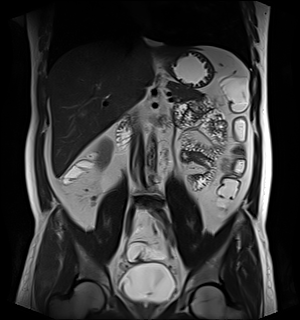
Bowel MRI (enterography), T2-weighted, coronal plane.
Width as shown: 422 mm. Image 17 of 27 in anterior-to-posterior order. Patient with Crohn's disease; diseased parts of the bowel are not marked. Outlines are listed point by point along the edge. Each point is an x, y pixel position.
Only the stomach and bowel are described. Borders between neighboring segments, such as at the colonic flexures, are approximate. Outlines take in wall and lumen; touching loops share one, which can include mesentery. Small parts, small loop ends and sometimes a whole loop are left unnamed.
This slice shows the stomach to the left of the midline, the duodenum on both sides of the midline, the jejunum/ileum to the left of the midline, the ascending colon to the right of the midline, the descending colon to the left of the midline and the sigmoid colon.
The stomach is seen at outline 191,50 203,54 209,60 215,71 210,82 202,87 195,88 182,84 172,77 166,69 168,63 174,60 182,53.
The duodenum appears in 2 parts: outline 124,115 128,115 129,117 132,135 126,148 120,149 116,145 115,130 120,119; outline 177,102 186,102 188,107 182,118 176,124 173,123 170,129 166,130 161,127 159,119 160,117 165,115 170,116 171,109 173,105.
The jejunum/ileum occupies outline 204,97 210,99 214,103 215,106 223,113 227,122 227,144 223,155 228,158 231,162 227,172 222,171 219,167 215,172 213,180 202,189 195,191 187,180 187,176 190,174 201,174 207,170 202,165 193,161 185,163 180,160 180,151 182,147 180,136 182,131 178,128 177,124 183,118 189,107 187,101 192,99 200,100, excluding the area inside outline 195,127 197,127 198,131 209,141 209,145 202,143 193,138 191,131.
Ascending colon: outline 91,152 96,152 98,155 97,158 94,161 93,166 84,171 71,183 65,185 62,182 63,175 75,162 82,159.
The descending colon lies in 2 separate regions: outline 238,116 243,116 246,120 246,139 243,143 246,167 242,176 239,178 240,186 235,198 226,210 221,210 216,205 216,189 220,184 221,177 227,173 231,167 233,159 231,150 237,143 232,136 232,122; outline 231,75 245,77 248,80 250,100 248,107 241,113 234,113 230,110 228,100 219,85 219,82 222,78.
The sigmoid colon lies at outline 133,241 145,241 153,249 162,252 165,257 163,259 147,259 134,264 129,263 126,259 124,250 125,246.